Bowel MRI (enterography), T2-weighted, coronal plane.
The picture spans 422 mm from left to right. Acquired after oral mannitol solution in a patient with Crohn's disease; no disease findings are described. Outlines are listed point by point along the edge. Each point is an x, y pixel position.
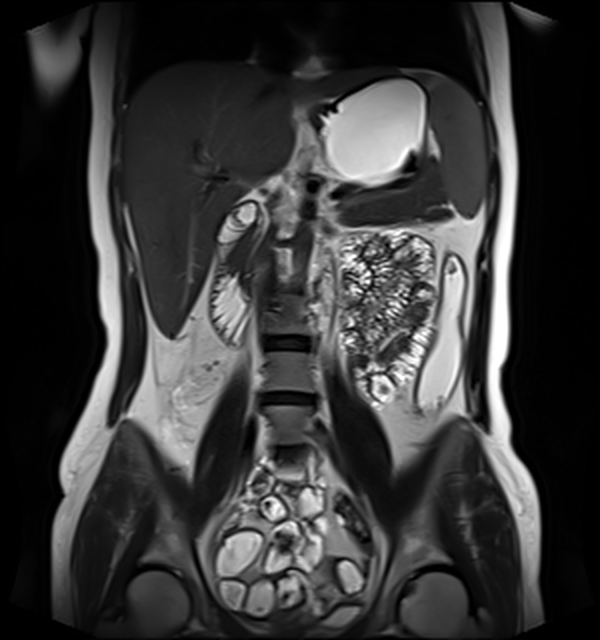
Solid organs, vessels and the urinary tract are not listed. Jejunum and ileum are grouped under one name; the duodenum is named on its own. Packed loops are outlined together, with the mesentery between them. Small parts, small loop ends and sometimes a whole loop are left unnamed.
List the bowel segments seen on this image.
Seen on this image: the stomach, the duodenum on the patient's right, the small intestine on both sides of the midline, the descending colon on the patient's left and the sigmoid colon on the patient's left.
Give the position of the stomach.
Outline (388, 76) (415, 78) (427, 90) (427, 135) (423, 149) (409, 162) (397, 181) (385, 187) (368, 189) (342, 181) (326, 165) (314, 125) (314, 112) (356, 88).
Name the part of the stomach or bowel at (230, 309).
Duodenum.
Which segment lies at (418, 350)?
Small intestine.
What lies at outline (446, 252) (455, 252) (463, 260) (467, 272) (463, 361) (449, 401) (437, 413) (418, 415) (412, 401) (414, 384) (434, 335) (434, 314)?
Descending colon.
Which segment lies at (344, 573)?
Sigmoid colon.